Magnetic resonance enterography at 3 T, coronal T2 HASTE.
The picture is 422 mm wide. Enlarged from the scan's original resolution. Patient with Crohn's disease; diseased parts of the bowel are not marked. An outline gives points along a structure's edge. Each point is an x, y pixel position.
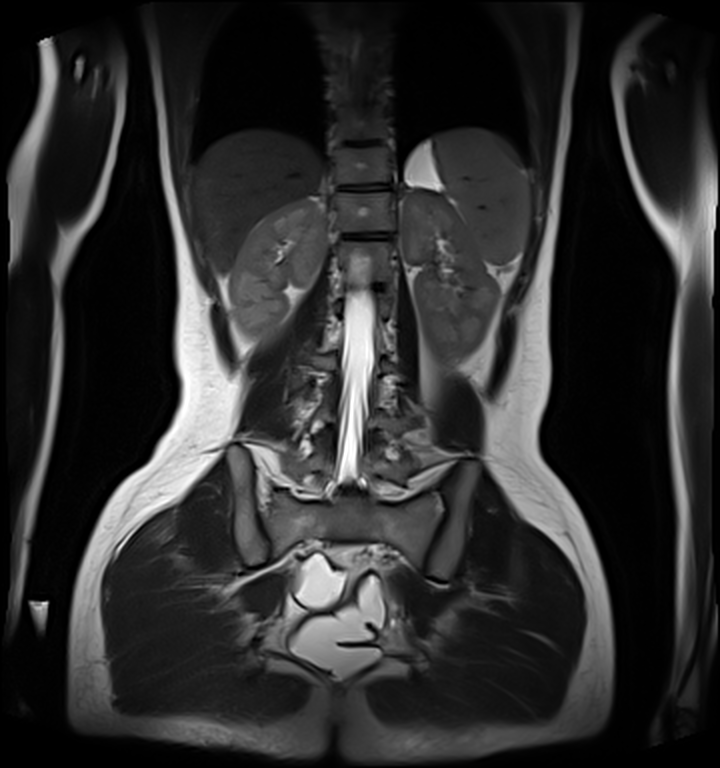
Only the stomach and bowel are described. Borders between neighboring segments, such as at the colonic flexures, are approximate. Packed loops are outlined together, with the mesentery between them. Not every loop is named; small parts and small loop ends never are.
Seen on this image: the stomach to the left of the midline, the sigmoid colon and the rectum.
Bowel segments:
- Stomach: outline (430, 136) (435, 142) (437, 163) (445, 176) (443, 195) (404, 183) (404, 162) (408, 154) (418, 142)
- Sigmoid colon: outline (314, 550) (327, 554) (338, 568) (349, 570) (341, 601) (328, 607) (325, 613) (300, 609) (290, 599) (296, 583) (294, 554) (305, 556)
- Rectum: outline (368, 568) (379, 574) (387, 604) (387, 625) (375, 640) (383, 648) (383, 659) (341, 683) (334, 683) (311, 663) (298, 661) (284, 647) (284, 636) (306, 614) (325, 614) (328, 608) (341, 604) (358, 574)